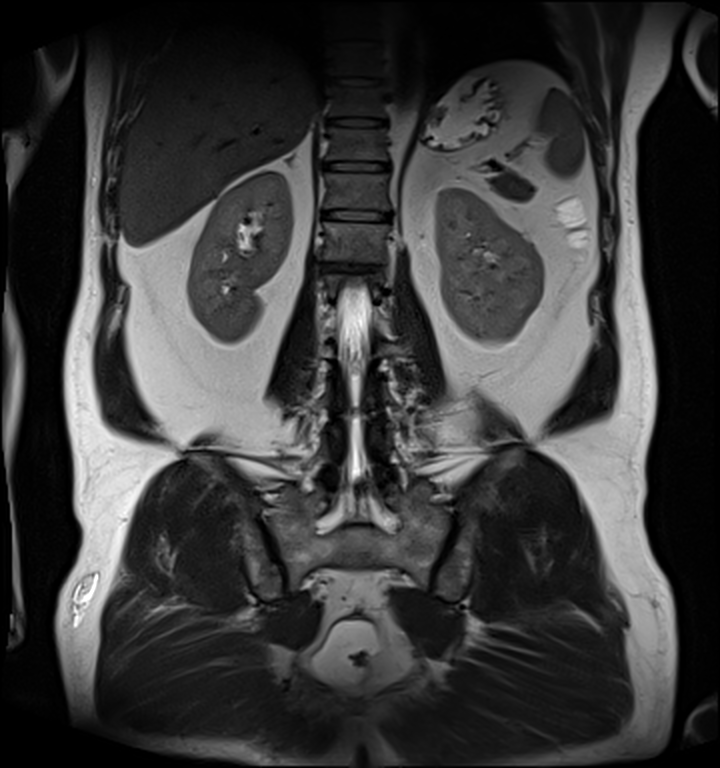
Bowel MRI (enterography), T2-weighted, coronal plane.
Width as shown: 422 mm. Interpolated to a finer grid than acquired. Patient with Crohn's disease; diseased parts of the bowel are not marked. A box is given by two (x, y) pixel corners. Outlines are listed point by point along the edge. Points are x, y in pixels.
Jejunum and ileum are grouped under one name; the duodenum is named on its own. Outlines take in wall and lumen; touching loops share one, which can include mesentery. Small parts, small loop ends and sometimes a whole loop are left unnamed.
Seen on this image: the stomach on the patient's left, the descending colon on the patient's left and the rectum.
{"stomach": "box (420, 74)-(501, 153)", "descending colon": "box (550, 192)-(587, 265)", "rectum": "box (308, 608)-(381, 685)"}